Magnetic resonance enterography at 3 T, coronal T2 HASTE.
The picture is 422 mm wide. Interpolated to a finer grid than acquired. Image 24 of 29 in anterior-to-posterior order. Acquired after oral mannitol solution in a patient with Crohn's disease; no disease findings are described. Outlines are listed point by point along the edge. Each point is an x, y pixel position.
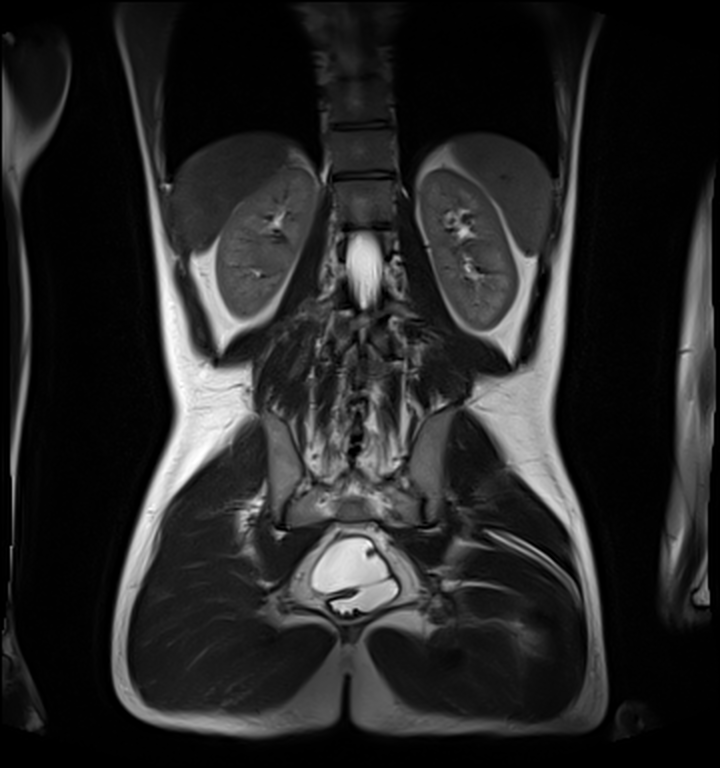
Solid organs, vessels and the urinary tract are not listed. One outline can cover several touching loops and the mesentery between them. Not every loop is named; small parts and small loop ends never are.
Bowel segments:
- Rectum: outline 342,534 369,536 389,560 401,580 401,595 393,603 367,615 344,619 328,611 325,595 310,589 312,564 326,544